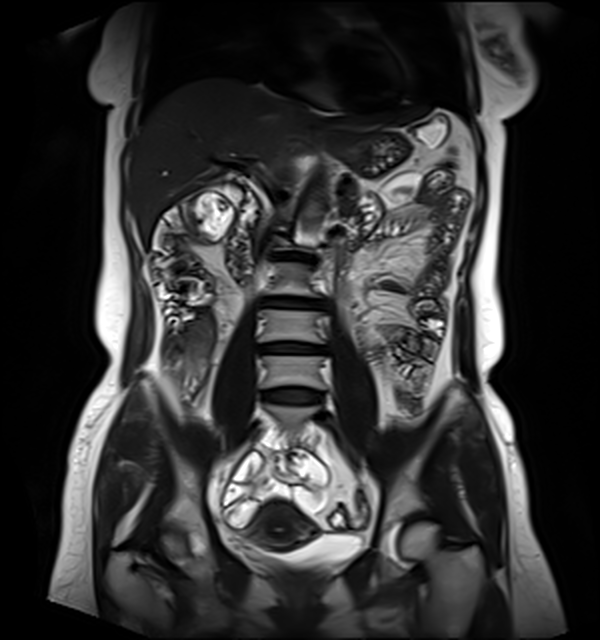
MR enterography, coronal T2-weighted HASTE.
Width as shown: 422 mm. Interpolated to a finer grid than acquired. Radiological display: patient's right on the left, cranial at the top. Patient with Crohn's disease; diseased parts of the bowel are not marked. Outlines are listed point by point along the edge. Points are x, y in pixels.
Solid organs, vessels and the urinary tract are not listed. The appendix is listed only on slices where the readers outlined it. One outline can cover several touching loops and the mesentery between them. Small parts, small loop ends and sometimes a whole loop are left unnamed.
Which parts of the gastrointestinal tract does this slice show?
This slice shows the stomach to the left of the midline, the duodenum on both sides of the midline, the small bowel on both sides of the midline, the cecum to the right of the midline, the ascending colon to the right of the midline, the transverse colon to the left of the midline, the descending colon to the left of the midline and the sigmoid colon to the left of the midline.
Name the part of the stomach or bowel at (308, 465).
Small bowel.
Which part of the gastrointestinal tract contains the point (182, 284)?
Ascending colon.
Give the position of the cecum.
Outline (214, 350) (203, 399) (197, 407) (192, 407) (182, 401) (178, 384) (160, 365) (160, 358) (164, 354) (211, 354).
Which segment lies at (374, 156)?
Stomach.